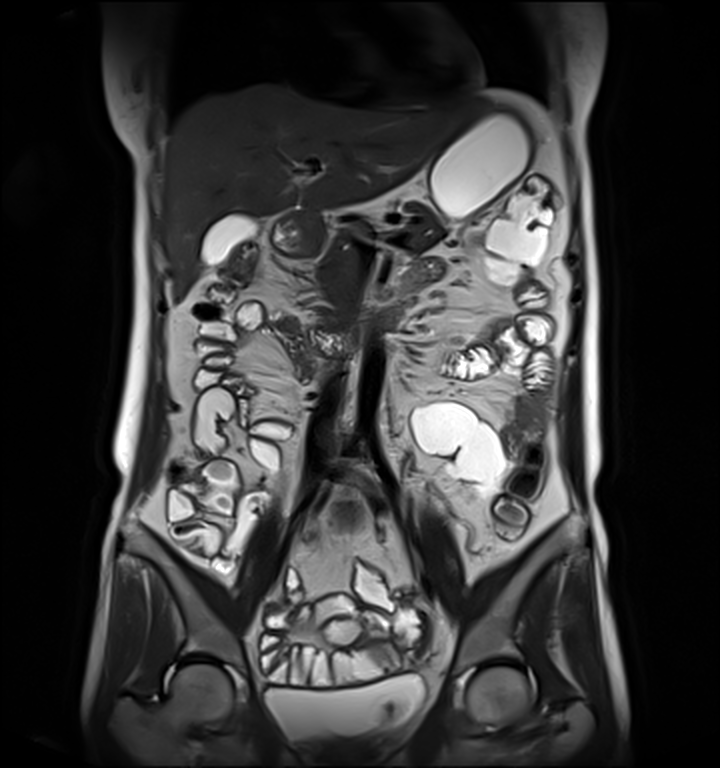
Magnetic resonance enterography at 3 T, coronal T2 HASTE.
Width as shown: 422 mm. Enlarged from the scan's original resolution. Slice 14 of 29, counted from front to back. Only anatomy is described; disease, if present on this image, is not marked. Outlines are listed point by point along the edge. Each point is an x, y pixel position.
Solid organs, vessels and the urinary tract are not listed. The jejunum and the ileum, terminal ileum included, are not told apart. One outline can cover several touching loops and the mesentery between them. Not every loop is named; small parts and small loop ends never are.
This slice shows the stomach on both sides, the duodenum on both sides, the small intestine on both sides, the cecum on the right side, the ascending colon on the right side, the transverse colon on both sides, the descending colon on the left side and the sigmoid colon.
Stomach, 2 separate parts: outline 290,210 311,210 321,216 327,236 321,255 288,257 270,247 270,224; outline 500,106 517,110 529,122 535,134 535,159 523,177 489,207 469,219 448,221 430,201 428,168 454,136 482,114.
Duodenum, 2 separate parts: outline 314,326 353,334 355,347 335,359 314,353 308,347 308,332; outline 414,260 421,260 419,279 423,287 409,298 397,327 393,331 384,331 378,325 378,314 396,299 400,276.
Small intestine, 5 separate parts: outline 200,478 203,484 201,505 207,517 226,528 230,527 230,518 236,513 236,496 242,488 249,490 263,484 273,498 253,528 231,575 220,575 200,563 168,533 164,513 166,490 176,487 172,484 191,484; outline 244,300 261,300 270,312 279,310 297,316 305,328 305,345 315,364 311,381 300,383 294,377 294,364 269,331 248,335 235,352 233,369 257,388 251,417 281,418 295,428 293,435 279,444 281,467 273,475 252,459 246,434 233,421 225,426 229,445 223,459 202,461 190,439 190,416 196,399 192,376 200,361 192,342 198,324 200,320 212,326 223,324 226,316 220,308 223,306 225,313 231,314; outline 288,566 299,572 306,600 339,590 353,596 360,606 391,616 396,611 394,592 407,590 409,601 425,616 425,633 415,661 373,683 353,687 308,689 270,683 258,667 256,642 262,631 264,608 284,603 282,582, minus the area inside outline 294,628 303,628 304,630 317,632 329,646 329,649 324,649 311,643 290,641 288,634 and outline 362,638 369,638 370,640 377,642 379,645 375,649 362,647 361,645 358,645 358,642; outline 426,256 441,260 445,266 443,279 431,285 420,279 420,262; outline 530,274 551,292 549,311 555,318 555,335 549,347 555,358 555,415 543,443 526,443 517,459 510,461 498,432 512,413 514,398 522,389 520,382 503,373 492,373 477,381 458,381 440,375 438,368 450,352 472,342 485,342 494,322 518,313 512,290.
The cecum lies at outline 224,456 239,466 243,476 243,487 235,496 235,513 229,519 208,513 202,505 204,484 200,468 210,460 223,460.
The ascending colon lies in 2 separate regions: outline 174,458 190,466 199,466 199,479 191,483 168,483 166,472; outline 214,282 237,292 237,297 229,305 219,306 225,316 219,325 194,319 188,313 194,304 212,303 206,297 206,288.
Transverse colon, 2 separate parts: outline 244,242 257,244 259,255 247,287 236,291 229,285 218,283 218,274 230,267; outline 532,172 545,174 559,194 549,230 549,247 541,263 523,281 513,287 496,287 484,275 482,232 500,213 506,198.
Descending colon: outline 530,442 543,444 549,454 545,487 535,501 527,502 531,521 494,525 490,513 492,498 504,493 502,480 514,467 520,450.
The sigmoid colon lies in 3 separate regions: outline 356,556 377,566 385,574 395,602 395,611 391,615 364,607 352,593 350,574; outline 436,400 465,404 499,436 507,456 499,480 499,491 503,493 481,497 468,493 448,475 445,459 426,455 416,447 408,429 408,414 412,408; outline 514,522 529,522 527,531 517,541 502,541 494,533 494,526.